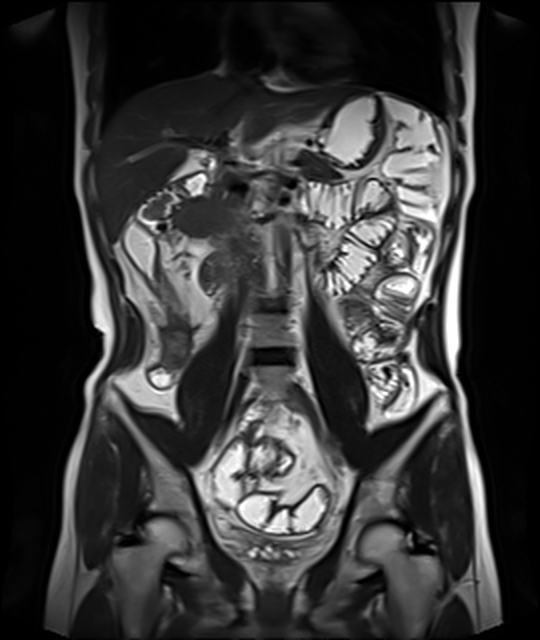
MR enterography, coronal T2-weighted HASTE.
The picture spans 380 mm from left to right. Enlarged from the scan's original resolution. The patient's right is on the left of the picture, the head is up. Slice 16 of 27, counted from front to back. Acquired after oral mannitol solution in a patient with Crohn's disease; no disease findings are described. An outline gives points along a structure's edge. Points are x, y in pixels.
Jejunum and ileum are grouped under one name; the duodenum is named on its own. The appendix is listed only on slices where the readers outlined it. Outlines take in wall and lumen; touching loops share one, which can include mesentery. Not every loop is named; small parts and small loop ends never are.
Seen on this image: the stomach on the left side, the duodenum on the right side, the small intestine on both sides, the cecum on the right side, the ascending colon on the right side, the transverse colon on both sides, the descending colon on the left side and the sigmoid colon.
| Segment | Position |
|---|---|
| stomach | outline 362,92 371,92 381,98 385,108 385,137 369,163 359,169 342,169 320,153 316,136 326,116 340,102 |
| duodenum | outline 196,170 205,170 209,174 209,187 201,197 186,199 175,210 173,223 181,234 177,243 156,237 136,221 136,212 144,200 162,186 |
| small intestine | outline 150,362 161,362 166,370 175,370 177,381 165,391 150,389 146,379; outline 218,250 227,250 230,254 247,254 251,258 251,265 237,279 222,285 217,295 208,297 198,283 198,272 202,262 211,258; outline 244,416 249,416 256,424 263,424 268,436 283,441 275,448 273,465 264,465 259,470 261,477 246,473 241,478 241,495 233,507 228,507 214,497 210,468 224,446 238,433 238,424; outline 360,178 377,178 393,194 399,223 411,224 411,235 415,240 411,269 419,274 419,293 407,324 407,353 399,354 403,373 397,389 381,405 368,391 366,370 350,347 338,302 314,283 316,274 334,257 342,230 326,229 326,224 315,213 302,213 296,209 296,192 310,180 335,186 342,180 |
| cecum | outline 162,340 189,346 185,361 177,369 166,369 162,365 |
| ascending colon | outline 132,220 139,222 157,240 161,269 173,288 179,305 191,314 191,333 195,338 193,345 176,343 160,335 160,322 168,314 152,293 148,282 130,265 122,249 122,232 |
| transverse colon | outline 190,242 209,242 213,246 213,251 205,259 199,258 199,271 195,275 188,271 188,258 192,254 186,246; outline 390,98 415,104 429,115 402,123 394,131 394,122 386,113 386,100 |
| descending colon | outline 422,116 433,118 441,142 441,157 433,168 433,187 443,202 443,209 439,219 431,224 435,234 433,257 423,273 416,273 412,269 412,252 418,242 412,235 412,218 398,209 394,190 382,175 380,164 394,149 396,128; outline 404,352 417,368 415,403 413,409 405,415 384,417 384,404 398,393 404,383 404,368 400,361 400,354 |
| sigmoid colon | outline 246,474 255,474 259,478 260,490 279,490 283,499 278,506 291,506 314,484 325,484 331,492 331,503 323,521 317,529 305,535 270,535 248,527 234,513 234,506 242,495 242,478; outline 282,442 293,450 295,467 287,477 276,477 268,481 260,475 260,470 264,466 274,465 276,448 |